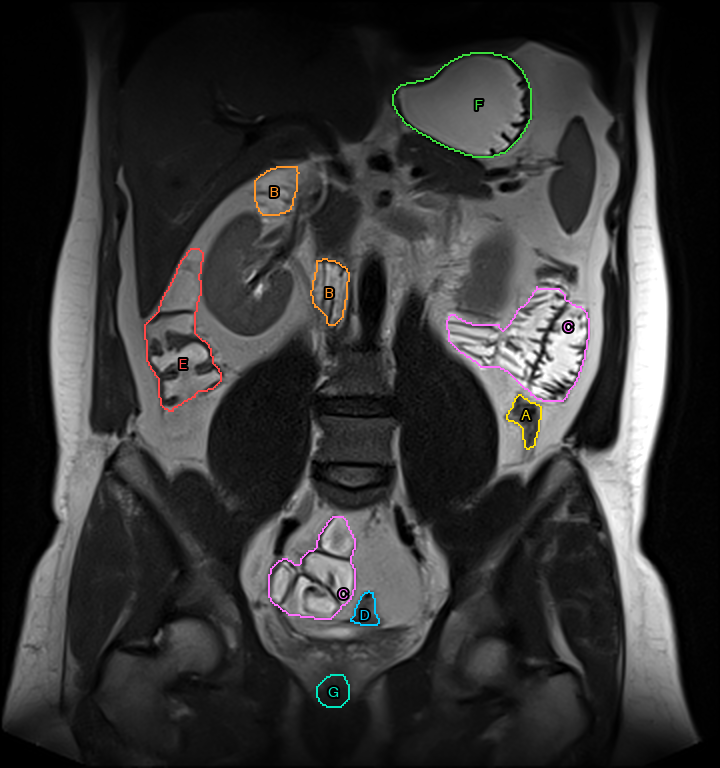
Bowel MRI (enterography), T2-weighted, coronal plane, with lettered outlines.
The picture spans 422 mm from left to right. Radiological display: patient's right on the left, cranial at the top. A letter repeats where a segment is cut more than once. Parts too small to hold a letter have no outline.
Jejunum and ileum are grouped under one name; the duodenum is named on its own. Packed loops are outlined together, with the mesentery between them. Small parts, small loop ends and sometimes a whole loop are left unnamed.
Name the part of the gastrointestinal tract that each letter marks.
A: descending colon
B: duodenum
C: small intestine
D: sigmoid colon
E: ascending colon
F: stomach
G: rectum